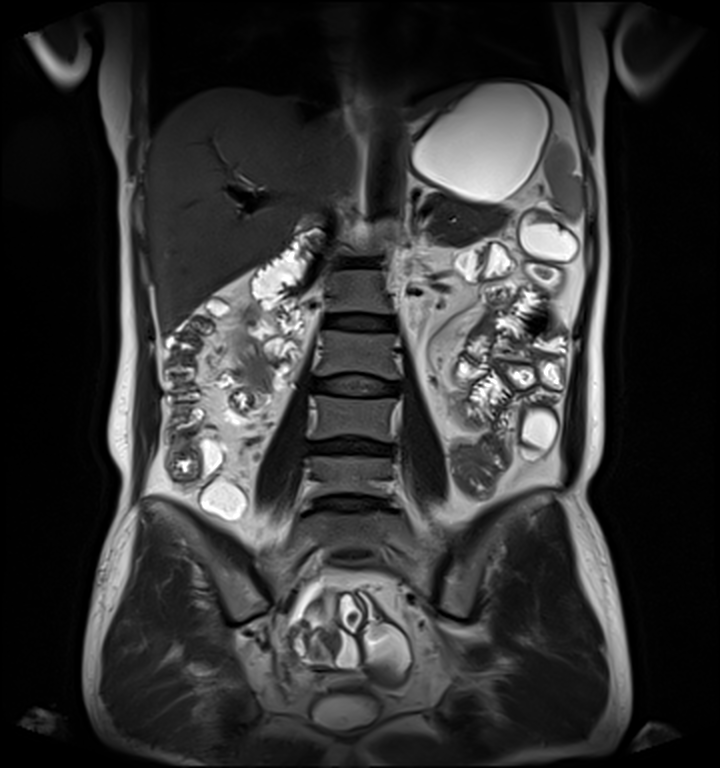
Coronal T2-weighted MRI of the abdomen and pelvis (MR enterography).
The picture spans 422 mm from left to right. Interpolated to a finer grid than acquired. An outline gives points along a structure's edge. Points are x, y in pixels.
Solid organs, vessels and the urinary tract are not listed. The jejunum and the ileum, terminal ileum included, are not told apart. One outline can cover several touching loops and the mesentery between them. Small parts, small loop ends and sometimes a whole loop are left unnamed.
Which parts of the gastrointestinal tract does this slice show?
Seen on this image: the stomach on the patient's left, the duodenum on the patient's right, the small bowel on both sides of the midline, the ascending colon on the patient's right, the descending colon on the patient's left, the sigmoid colon and the rectum.
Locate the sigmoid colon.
Outline 358,588 369,592 377,605 405,630 373,657 363,661 358,634 366,621 366,606 356,595.
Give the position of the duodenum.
Outline 310,226 319,226 321,237 311,246 305,277 293,290 303,306 303,327 297,335 284,335 268,310 258,307 250,297 248,282 258,266 283,250 298,230.
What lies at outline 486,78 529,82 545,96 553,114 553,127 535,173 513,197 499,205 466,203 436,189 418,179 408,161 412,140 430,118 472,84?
Stomach.
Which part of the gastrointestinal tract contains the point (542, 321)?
Descending colon.
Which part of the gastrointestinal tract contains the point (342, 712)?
Rectum.